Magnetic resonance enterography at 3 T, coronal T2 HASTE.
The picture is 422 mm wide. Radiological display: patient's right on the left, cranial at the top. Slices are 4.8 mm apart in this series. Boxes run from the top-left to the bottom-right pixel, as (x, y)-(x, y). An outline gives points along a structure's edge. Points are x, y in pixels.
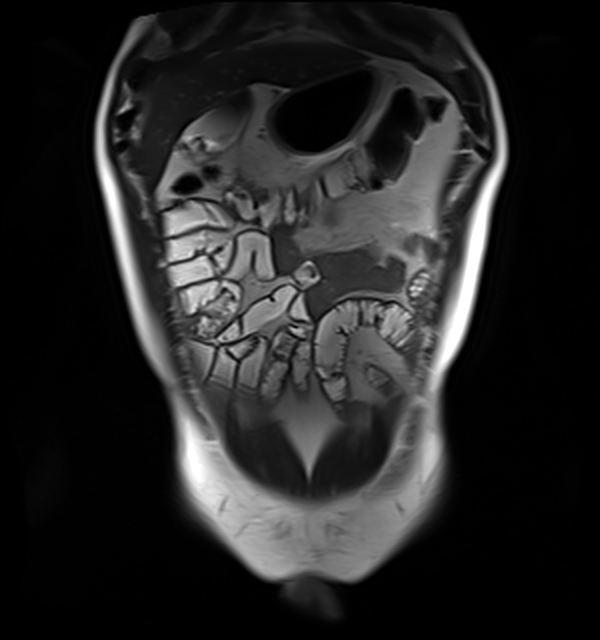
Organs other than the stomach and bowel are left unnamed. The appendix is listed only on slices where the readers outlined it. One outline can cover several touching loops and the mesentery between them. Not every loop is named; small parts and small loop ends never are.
Seen on this image: the stomach, the jejunum/ileum on both sides, the ascending colon on the right side and the transverse colon on both sides.
{"stomach": "box (266, 66)-(381, 155)", "jejunum/ileum": "outline (198, 198) (231, 204) (241, 220) (235, 224) (232, 234) (249, 228) (250, 224) (264, 232) (289, 228) (289, 237) (295, 240) (300, 258) (347, 254) (368, 246) (375, 248) (375, 255) (369, 262) (372, 266) (381, 266) (385, 270) (388, 256) (401, 258) (405, 275) (395, 293) (384, 293) (381, 289) (350, 289) (340, 293) (332, 304) (350, 296) (373, 296) (407, 306) (408, 280) (414, 272) (422, 268) (427, 270) (431, 274) (429, 305) (419, 316) (419, 327) (429, 341) (415, 354) (415, 371) (410, 373) (406, 356) (390, 347) (373, 327) (362, 325) (349, 336) (347, 344) (345, 373) (349, 378) (351, 409) (345, 415) (334, 411) (313, 375) (309, 378) (307, 391) (300, 393) (288, 383) (275, 403) (264, 403) (257, 395) (237, 391) (223, 395) (208, 393) (190, 367) (180, 304) (172, 299) (174, 292) (162, 269) (162, 236) (158, 227) (158, 214) (164, 208) (169, 208) (174, 202), minus the area inside outline (248, 274) (253, 274) (255, 279) (260, 282) (273, 282) (282, 276) (285, 276) (287, 281) (276, 285) (269, 293) (254, 299) (245, 309) (242, 309) (242, 300) (244, 299) (242, 280) and outline (282, 316) (287, 318) (287, 323) (280, 325) (269, 337) (262, 333) (262, 328) (266, 324); box (364, 364)-(395, 397)", "ascending colon": "box (170, 164)-(221, 195)", "transverse colon": "outline (232, 86) (245, 88) (253, 100) (245, 137) (231, 151) (217, 157) (206, 157) (194, 165) (190, 150) (182, 139) (182, 128) (201, 118) (218, 101) (218, 96); outline (404, 86) (413, 90) (418, 100) (424, 96) (441, 96) (447, 100) (447, 107) (441, 119) (428, 121) (423, 133) (411, 144) (409, 161) (397, 181) (390, 181) (375, 191) (350, 191) (337, 201) (326, 199) (293, 229) (274, 227) (271, 231) (264, 231) (255, 223) (242, 223) (232, 204) (222, 201) (222, 192) (234, 183) (236, 176) (241, 176) (244, 184) (251, 182) (254, 190) (305, 190) (326, 162) (344, 152) (364, 149) (364, 142) (384, 113) (392, 92)"}